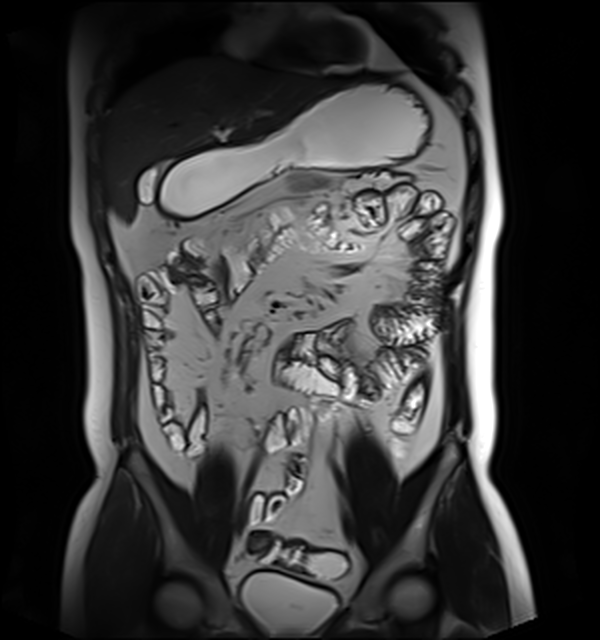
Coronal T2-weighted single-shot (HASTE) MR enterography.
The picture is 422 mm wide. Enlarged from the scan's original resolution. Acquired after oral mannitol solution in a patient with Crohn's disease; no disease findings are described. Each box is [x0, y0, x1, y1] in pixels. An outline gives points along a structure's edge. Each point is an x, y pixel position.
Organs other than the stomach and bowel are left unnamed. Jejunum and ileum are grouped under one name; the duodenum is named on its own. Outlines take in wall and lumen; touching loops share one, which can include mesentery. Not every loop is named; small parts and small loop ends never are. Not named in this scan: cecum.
The slice passes through the stomach on both sides, the small intestine on both sides, the ascending colon on the right side, the transverse colon, the descending colon on the left side and the sigmoid colon on both sides.
{"stomach": "outline 362,80 403,82 423,98 433,116 433,129 429,145 415,159 369,171 340,173 323,169 288,169 193,221 170,219 156,209 156,182 174,160 216,142 257,140 314,100", "small intestine": "outline 188,236 193,236 203,244 207,267 201,273 215,282 219,306 217,311 223,325 219,337 214,337 202,321 185,285 175,293 167,294 171,298 171,305 161,321 173,332 173,339 163,346 159,355 167,362 163,385 173,394 173,417 187,428 186,457 168,445 160,431 162,424 158,421 150,401 142,316 134,295 134,280 142,272 163,266 166,256 176,248 181,248; outline 292,452 305,454 309,460 303,491 279,510 275,521 262,521 250,527 250,496 254,492 271,494 284,487 286,464; outline 288,224 301,232 299,241 256,275 252,262 262,240 268,235 268,230 275,232; outline 402,184 417,186 420,190 437,190 445,200 445,209 455,216 455,229 443,268 441,327 427,348 427,367 422,367 384,393 369,409 342,403 341,409 327,421 316,419 311,435 303,445 268,453 262,440 270,418 290,406 308,403 303,393 274,385 270,379 276,350 294,332 319,330 336,320 351,318 353,323 347,336 347,349 336,351 330,347 327,353 336,358 345,356 358,366 373,360 376,350 382,345 370,331 370,310 374,304 402,301 408,289 408,270 414,256 398,237 397,223 366,231 352,211 350,198 366,188 385,194 390,188; box [286, 172, 329, 189]; outline 320,202 327,202 331,206 331,227 339,234 340,240 355,246 353,251 330,249 319,235 314,235 308,229 308,216", "ascending colon": "outline 254,234 261,238 261,245 251,262 253,281 229,309 224,309 218,303 220,290 210,270 216,265 220,248 226,242 243,248", "transverse colon": "box [266, 204, 293, 231]; outline 380,168 413,172 419,181 415,185 402,183 390,187 385,193 380,193 373,187 347,195 340,191 346,178", "descending colon": "outline 422,368 431,370 431,393 421,425 415,431 392,429 388,425 388,418 398,407 400,396 410,385 412,378", "sigmoid colon": "box [244, 530, 351, 581]; outline 390,428 392,430 411,430 412,432 417,430 405,438 405,449 401,455 396,455 390,447 390,442 394,437"}